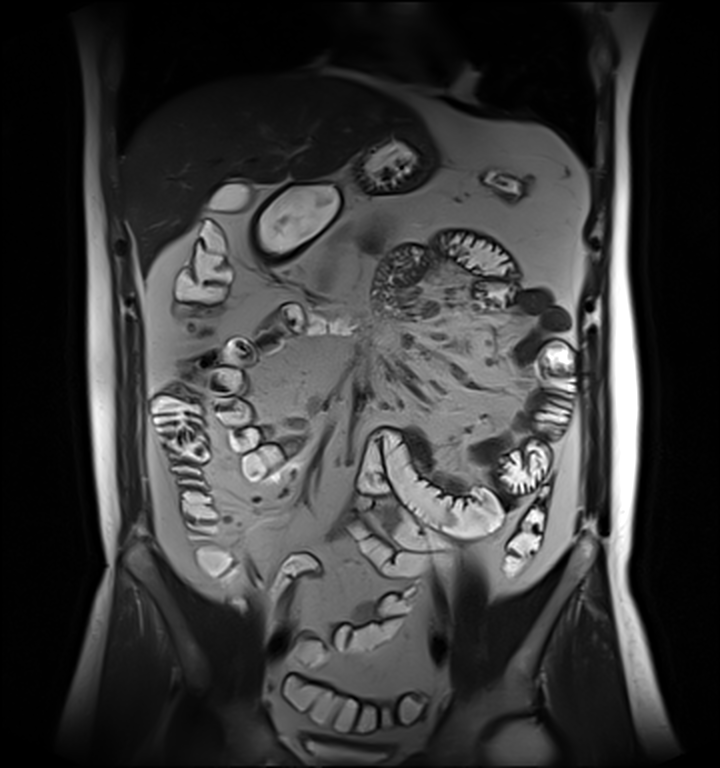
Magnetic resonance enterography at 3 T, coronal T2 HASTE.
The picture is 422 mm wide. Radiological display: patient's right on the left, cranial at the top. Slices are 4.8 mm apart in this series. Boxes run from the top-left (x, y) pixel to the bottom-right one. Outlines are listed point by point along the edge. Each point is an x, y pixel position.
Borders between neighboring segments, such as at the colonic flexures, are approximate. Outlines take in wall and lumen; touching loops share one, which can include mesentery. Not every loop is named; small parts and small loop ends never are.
{"stomach": "box (248, 180) to (345, 265); box (350, 126) to (443, 195)", "jejunum/ileum": "outline 282,302 299,302 308,312 326,318 353,320 357,329 345,337 329,333 315,337 294,335 281,351 262,357 247,370 251,384 247,397 255,408 257,423 271,426 274,438 288,433 284,427 288,418 305,418 309,424 307,441 293,458 295,471 281,483 250,483 240,473 238,454 228,447 226,428 210,409 208,376 218,363 218,346 230,336 249,338; outline 292,552 315,554 323,564 323,575 300,577 279,597 252,583 258,576 269,582 280,562; outline 444,228 469,228 489,234 515,256 526,288 549,288 557,303 567,310 571,327 561,337 575,348 579,372 573,419 563,437 553,444 551,477 517,502 499,531 477,541 458,543 447,563 436,563 419,580 413,609 391,641 365,655 346,655 330,647 327,661 317,669 308,669 290,655 292,640 300,632 315,634 329,648 334,624 355,622 360,604 375,602 384,592 401,590 408,583 405,579 382,577 351,537 332,539 328,535 352,495 368,434 378,426 419,428 431,444 438,472 466,484 487,484 488,468 474,463 468,457 468,448 490,436 511,432 516,414 524,409 528,394 538,385 529,371 516,367 510,359 514,344 538,320 509,311 478,311 470,299 472,276 451,261 432,269 411,290 411,299 393,315 378,315 374,311 370,286 374,270 386,254 402,242 423,244", "cecum": "box (188, 532) to (239, 581)", "ascending colon": "outline 204,348 215,348 217,352 217,363 205,374 205,387 201,388 205,396 205,431 211,446 211,459 203,468 203,475 221,516 215,533 186,529 178,511 180,490 176,476 170,471 170,460 148,413 148,400 178,377 178,360; box (170, 266) to (231, 339)", "transverse colon": "outline 204,218 213,218 227,236 227,257 235,272 233,283 224,279 219,271 206,273 188,265 192,244; box (478, 168) to (531, 205)", "descending colon": "outline 548,482 553,482 553,493 543,543 523,573 510,579 500,567 506,553 504,544 540,488", "sigmoid colon": "outline 288,672 325,680 338,690 378,704 393,702 404,692 423,692 429,696 429,707 425,717 411,727 374,729 363,735 336,733 314,725 282,699 280,684"}